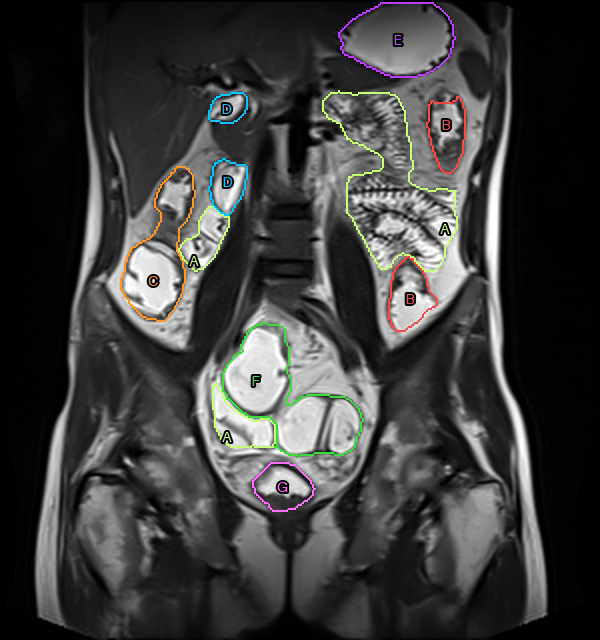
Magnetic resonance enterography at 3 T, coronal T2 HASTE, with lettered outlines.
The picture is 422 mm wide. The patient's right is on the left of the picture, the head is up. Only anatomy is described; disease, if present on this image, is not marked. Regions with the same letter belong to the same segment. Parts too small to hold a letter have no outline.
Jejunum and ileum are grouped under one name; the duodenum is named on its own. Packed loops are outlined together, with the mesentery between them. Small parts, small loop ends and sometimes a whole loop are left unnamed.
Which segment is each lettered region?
A: small intestine
B: descending colon
C: ascending colon
D: duodenum
E: stomach
F: sigmoid colon
G: rectum